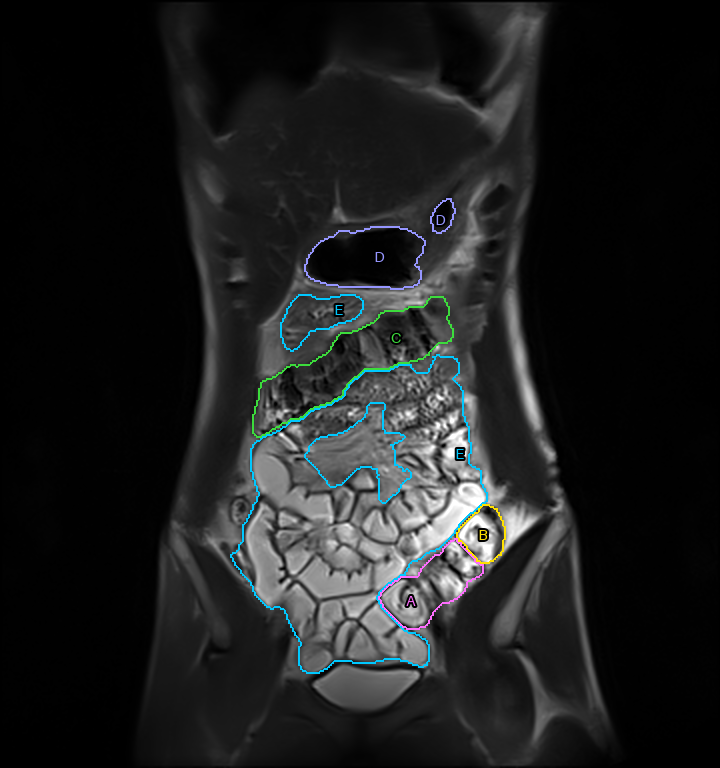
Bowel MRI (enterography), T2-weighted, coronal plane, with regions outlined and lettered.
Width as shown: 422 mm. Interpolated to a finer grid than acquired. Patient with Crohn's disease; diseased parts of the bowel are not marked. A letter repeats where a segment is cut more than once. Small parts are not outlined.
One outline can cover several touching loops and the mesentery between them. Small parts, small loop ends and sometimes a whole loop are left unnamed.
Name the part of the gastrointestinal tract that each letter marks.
A: sigmoid colon
B: descending colon
C: transverse colon
D: stomach
E: small bowel